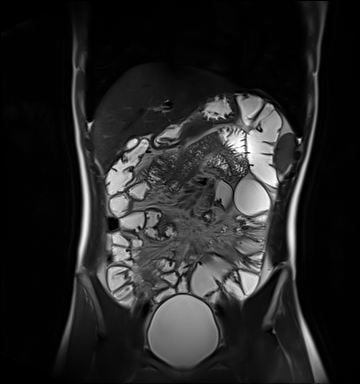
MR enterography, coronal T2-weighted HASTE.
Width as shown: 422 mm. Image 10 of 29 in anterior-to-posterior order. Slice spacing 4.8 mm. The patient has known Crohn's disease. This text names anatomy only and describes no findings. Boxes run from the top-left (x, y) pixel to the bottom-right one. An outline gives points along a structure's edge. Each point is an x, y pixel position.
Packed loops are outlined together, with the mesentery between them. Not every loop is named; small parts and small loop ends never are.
This slice shows the stomach on both sides of the midline, the small intestine on both sides of the midline, the ascending colon to the right of the midline, the transverse colon on both sides of the midline, the descending colon to the left of the midline and the sigmoid colon.
Stomach, 2 separate parts: outline 189,117 191,119 183,126 181,136 174,145 159,149 152,147 150,139 154,134 160,132 170,123 178,122; box (198, 93) to (239, 124).
Small intestine, 4 separate parts: outline 226,124 236,125 246,133 245,159 247,173 242,175 235,184 231,185 220,176 216,169 208,165 208,160 214,154 221,152 227,154 227,151 220,146 200,161 197,174 177,192 171,192 164,186 155,187 143,200 132,203 133,210 144,210 149,207 159,209 162,212 163,220 172,222 177,231 174,238 162,241 151,240 145,237 141,232 139,234 143,240 143,245 139,273 144,276 144,271 147,268 150,268 148,263 153,259 170,257 174,253 174,258 177,261 181,260 191,246 201,253 206,252 195,262 187,277 188,293 176,293 159,303 153,303 150,297 152,283 148,280 144,287 147,293 146,296 141,297 131,307 120,305 113,298 105,279 106,269 113,258 110,254 112,233 120,227 119,220 109,211 109,197 124,191 133,182 135,173 147,166 155,156 166,151 182,152 191,143; box (201, 210) to (213, 222); outline 234,248 242,256 261,252 264,249 263,266 260,272 256,273 259,276 259,281 255,288 242,299 224,296 213,304 209,303 206,301 220,288 226,276 238,268 232,261 237,256; outline 235,214 239,214 248,218 253,223 262,225 262,237 259,240 249,236 237,237 234,231 237,225 234,219.
Ascending colon, 2 separate parts: outline 107,216 112,216 118,220 118,228 111,233 111,245 108,252 104,249 103,246 104,234 106,230 105,220; outline 142,138 146,138 148,140 149,148 143,155 139,163 135,167 124,162 121,157 122,153 126,150 129,151 132,149.
The transverse colon lies in 2 separate regions: outline 120,156 124,163 134,167 134,176 124,190 109,195 104,183 105,174; outline 243,93 257,94 266,101 260,114 249,127 241,120 239,104 235,97 235,95.
The descending colon occupies outline 267,101 272,103 282,118 282,127 274,144 273,153 273,165 277,173 278,185 274,190 265,187 271,201 261,181 249,171 246,158 247,133 261,114.
Sigmoid colon, 4 separate parts: outline 207,252 215,252 224,256 237,268 230,271 221,281 219,288 207,300 205,300 189,292 188,277 196,262; box (209, 177) to (232, 210); outline 250,172 263,185 271,202 269,217 265,224 251,221 248,216 240,213 235,205 234,194 237,181; outline 239,237 249,237 258,241 262,240 265,243 264,248 261,251 255,250 251,253 242,255 234,247 235,241.